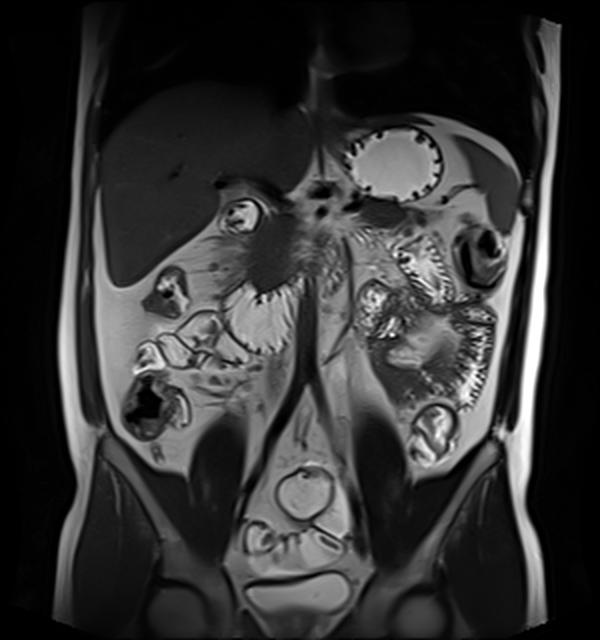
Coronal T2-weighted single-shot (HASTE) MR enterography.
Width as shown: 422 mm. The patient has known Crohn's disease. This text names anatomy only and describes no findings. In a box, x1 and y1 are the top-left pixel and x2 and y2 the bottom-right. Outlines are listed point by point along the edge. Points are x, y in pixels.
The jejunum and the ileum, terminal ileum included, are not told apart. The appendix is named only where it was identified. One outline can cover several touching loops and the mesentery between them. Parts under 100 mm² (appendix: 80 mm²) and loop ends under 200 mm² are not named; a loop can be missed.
The stomach occupies box x1=338 y1=124 x2=443 y2=205.
Duodenum, 3 separate parts: outline 326,240 335,240 347,252 349,263 345,273 339,281 331,284 325,295 316,291 316,284 311,279 306,279 301,284 301,293 305,297 299,306 287,349 279,355 254,353 228,327 226,316 220,309 218,296 226,275 224,266 228,262 243,266 257,287 267,290 285,280 300,258 317,250; box x1=220 y1=196 x2=263 y2=235; box x1=350 y1=222 x2=385 y2=247.
The small bowel appears in 3 parts: outline 206,308 223,312 227,327 253,352 253,357 243,367 170,367 167,370 169,383 183,390 191,406 189,425 178,429 168,423 170,400 164,382 149,373 132,375 136,346 142,340 153,338 170,320; outline 336,482 343,494 341,503 351,516 341,555 323,569 307,575 262,577 254,573 242,547 248,522 263,520 276,534 299,534 313,526 330,506 336,505; outline 396,230 415,230 431,236 455,287 462,292 479,292 497,316 487,377 475,405 469,409 458,409 445,397 428,397 413,407 394,407 370,367 366,338 356,323 358,292 372,278 390,288 401,288 408,283 380,243 386,232, excluding the area inside outline 424,314 445,318 451,335 440,341 431,353 420,355 408,343 406,336 418,329 420,318.
The appendix occupies box x1=152 y1=444 x2=163 y2=461.
Cecum: box x1=122 y1=374 x2=169 y2=441.
The ascending colon occupies box x1=140 y1=270 x2=191 y2=319.
The descending colon lies at box x1=452 y1=222 x2=507 y2=293.
Sigmoid colon, 2 separate parts: box x1=274 y1=464 x2=335 y2=525; box x1=408 y1=402 x2=459 y2=469.